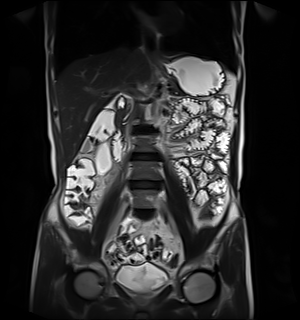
Coronal T2-weighted MRI of the abdomen and pelvis (MR enterography).
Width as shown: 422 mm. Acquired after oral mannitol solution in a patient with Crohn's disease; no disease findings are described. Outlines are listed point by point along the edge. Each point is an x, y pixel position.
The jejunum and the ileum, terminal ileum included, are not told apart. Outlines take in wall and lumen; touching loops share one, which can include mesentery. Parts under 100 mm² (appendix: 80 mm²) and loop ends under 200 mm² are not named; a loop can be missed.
The slice passes through the stomach on the left side, the duodenum on both sides, the small intestine (jejunum and ileum) on both sides, the cecum on the right side, the ascending colon on the right side, the transverse colon on the right side, the descending colon on the left side and the sigmoid colon.
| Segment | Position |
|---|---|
| stomach | outline 184,55 193,55 204,59 213,59 218,61 221,64 226,77 222,87 214,94 207,96 192,96 185,94 179,88 175,79 166,72 164,67 165,63 |
| duodenum | outline 116,127 122,128 124,139 127,143 126,152 119,162 113,160 109,142 109,137; outline 120,95 123,95 126,98 127,106 125,109 117,110 114,107 114,103 116,98; outline 170,97 174,97 177,100 175,108 172,111 169,110 168,108 |
| small intestine (jejunum and ileum) | outline 125,217 131,218 132,222 136,226 136,230 129,236 131,238 142,234 145,237 149,250 161,250 164,247 169,250 167,254 168,259 165,262 157,261 152,263 146,261 141,264 133,265 126,263 114,270 110,267 108,261 105,258 105,249 108,243 116,237 120,223; outline 214,95 217,99 224,99 227,106 224,119 230,133 227,155 227,188 224,194 222,210 216,214 211,210 207,203 202,207 194,205 183,189 173,166 174,153 178,148 176,146 176,143 170,139 172,132 169,129 169,121 171,114 176,108 178,102 177,98 187,96 203,100 |
| cecum | outline 79,201 83,201 83,203 88,204 93,209 94,220 89,227 74,224 66,219 63,212 63,204 75,204 |
| ascending colon | outline 81,158 88,158 94,164 98,174 94,177 96,184 88,198 79,200 75,203 63,203 66,168; outline 106,107 115,112 115,128 108,137 108,139 99,144 94,152 85,154 80,153 80,146 88,132 91,123 96,115 |
| transverse colon | outline 106,142 109,146 112,164 105,174 101,175 98,173 97,168 92,160 92,156 96,152 99,145 |
| descending colon | outline 217,93 227,93 230,96 231,104 228,106 224,98 217,98 215,96 |
| sigmoid colon | outline 155,234 161,238 163,247 151,250 148,247 148,243 149,239 153,237; outline 175,254 178,254 177,264 174,268 170,268 166,264; outline 206,204 209,206 210,210 213,214 213,219 211,221 208,219 202,221 199,217 201,209 |